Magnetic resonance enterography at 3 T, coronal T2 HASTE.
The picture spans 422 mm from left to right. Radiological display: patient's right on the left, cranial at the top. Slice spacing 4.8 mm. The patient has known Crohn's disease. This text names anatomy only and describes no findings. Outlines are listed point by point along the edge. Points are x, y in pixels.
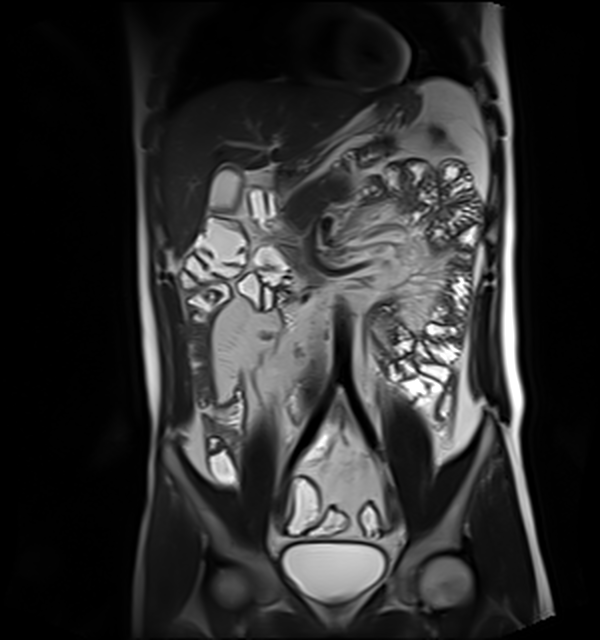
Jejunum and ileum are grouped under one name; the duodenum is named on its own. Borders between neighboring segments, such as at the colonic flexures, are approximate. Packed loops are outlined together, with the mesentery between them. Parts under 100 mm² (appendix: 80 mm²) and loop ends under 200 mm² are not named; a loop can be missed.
The stomach occupies outline 398,88 413,88 423,94 423,109 417,121 389,133 352,135 340,143 303,181 283,191 276,189 274,176 278,166 301,156 302,152 335,134 358,112 369,108 388,92.
Duodenum: outline 368,182 377,182 379,184 379,195 375,199 368,199 366,197 366,184.
The jejunum/ileum lies in 2 separate regions: outline 264,244 279,248 287,260 291,279 283,287 293,294 291,305 295,329 288,331 282,327 282,318 275,307 269,313 256,313 235,291 231,303 221,308 215,320 211,347 215,385 219,392 217,403 232,397 238,383 238,370 243,372 247,392 245,437 239,434 239,445 233,452 237,479 228,485 216,481 204,461 204,428 200,412 209,414 212,406 200,409 194,403 194,374 188,363 190,328 184,302 188,296 214,282 227,282 233,288 242,274 256,271 252,256; outline 412,156 427,158 434,170 444,161 442,158 461,160 467,166 483,204 483,229 477,236 473,279 469,284 471,303 463,320 463,347 459,357 447,366 449,375 441,384 441,393 425,407 412,405 407,397 388,387 384,378 372,371 362,353 362,318 374,304 384,300 395,302 397,309 393,315 412,332 423,332 430,310 448,283 444,277 444,264 450,259 450,254 436,255 428,249 424,239 426,228 410,221 413,213 398,211 399,197 388,199 382,195 371,205 358,203 358,184 366,176 381,176 386,162, minus the area inside outline 368,182 377,182 379,184 379,195 375,199 368,199 366,197 366,184.
The ascending colon occupies outline 212,216 239,220 249,236 251,253 237,277 214,281 199,289 184,289 178,279 184,256 194,247 200,228.
Transverse colon, 2 separate parts: outline 254,186 273,192 277,215 271,220 269,227 258,225 248,213 246,194; outline 386,136 391,136 397,142 397,151 378,161 373,167 350,171 340,163 340,156 348,148 357,148 374,138.
Sigmoid colon, 3 separate parts: outline 298,474 305,474 319,484 322,514 330,504 337,504 340,510 351,516 351,525 345,531 329,537 280,535 278,522 284,511 288,486; outline 366,500 373,500 381,514 381,535 375,539 364,539 356,521 358,508; outline 452,372 457,374 455,413 449,421 436,421 434,404.